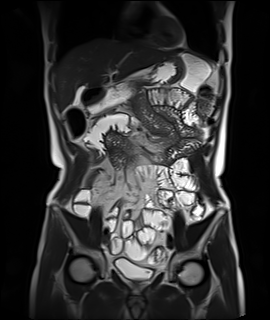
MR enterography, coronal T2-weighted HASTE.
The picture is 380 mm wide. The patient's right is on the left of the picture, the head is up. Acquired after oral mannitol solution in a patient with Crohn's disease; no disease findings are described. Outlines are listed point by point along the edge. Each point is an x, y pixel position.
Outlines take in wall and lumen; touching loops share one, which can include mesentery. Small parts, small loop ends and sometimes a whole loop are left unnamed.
The stomach appears in 2 parts: outline 121,81 128,82 134,90 132,96 124,104 106,109 96,114 88,113 86,107 81,101 81,94 85,89 94,87 106,89; outline 172,58 177,58 181,61 182,72 180,77 170,84 152,84 149,80 149,73 156,65 164,60.
The small bowel appears in 3 parts: outline 97,168 101,168 103,170 103,177 101,180 102,191 97,198 90,200 92,208 89,216 86,218 80,217 72,210 72,199 81,188 85,186 85,181 90,171; outline 156,87 166,89 174,87 180,88 194,95 197,101 198,116 204,120 202,127 203,144 189,157 189,162 192,174 198,186 198,192 195,194 195,202 190,205 180,207 171,214 170,226 166,230 156,232 153,242 151,244 147,243 144,246 147,250 146,257 142,260 136,261 129,258 123,252 116,255 113,255 109,252 108,245 110,234 104,227 103,221 109,215 109,210 118,199 122,200 122,204 115,229 117,233 120,232 122,216 127,209 131,210 130,218 132,220 135,220 138,217 141,209 145,205 144,197 146,194 148,194 153,200 156,209 162,208 157,201 156,180 141,175 135,171 136,166 146,165 150,162 147,157 149,152 155,153 162,149 160,144 152,142 148,139 144,129 138,129 140,123 134,112 137,92 141,88 149,89; outline 111,131 127,136 131,144 128,153 133,158 133,162 119,170 116,170 112,166 104,143 105,136.
The ascending colon lies at outline 69,108 79,108 85,117 86,126 84,133 82,133 77,138 73,137 72,132 64,119 64,112.
The transverse colon lies in 2 separate regions: outline 115,112 124,112 131,116 134,116 139,123 138,128 133,129 127,134 112,130 109,131 104,136 103,141 106,154 100,160 99,163 94,164 91,161 92,154 90,149 85,145 83,138 100,116; outline 185,52 189,52 205,59 212,67 211,74 205,81 205,84 199,89 197,94 183,89 179,85 179,82 184,73 181,56.
The descending colon lies in 2 separate regions: outline 197,193 200,193 202,195 203,202 206,206 204,216 198,219 190,218 189,216 190,207 197,201; outline 206,84 212,88 213,93 216,97 216,103 211,117 203,119 198,113 198,93.
The sigmoid colon occupies outline 158,245 164,247 166,251 166,258 159,263 152,265 149,264 147,262 147,256.